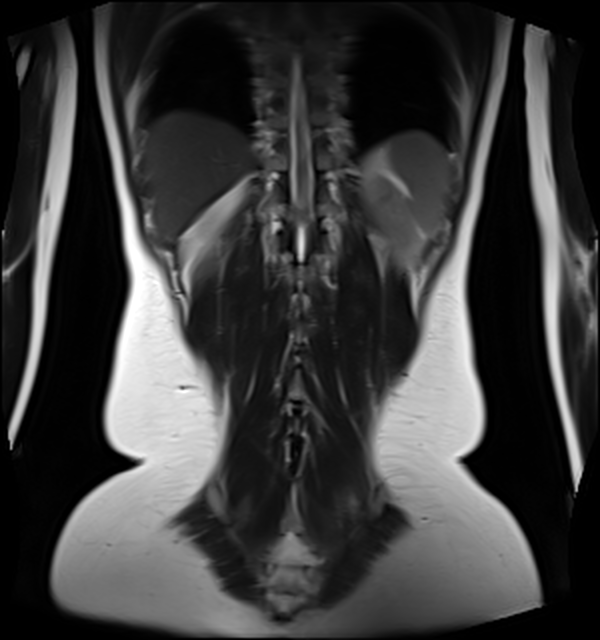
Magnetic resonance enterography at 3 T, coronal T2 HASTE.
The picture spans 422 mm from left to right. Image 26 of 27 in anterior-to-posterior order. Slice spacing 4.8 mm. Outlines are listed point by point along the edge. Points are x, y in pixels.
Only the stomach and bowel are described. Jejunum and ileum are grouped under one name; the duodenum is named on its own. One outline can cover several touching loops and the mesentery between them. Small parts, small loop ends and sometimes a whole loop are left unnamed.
This image shows no part of the stomach, small intestine, colon or rectum.